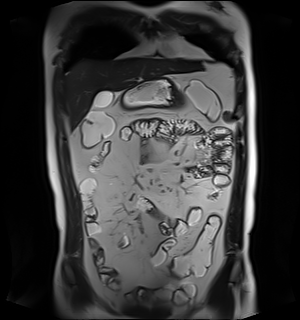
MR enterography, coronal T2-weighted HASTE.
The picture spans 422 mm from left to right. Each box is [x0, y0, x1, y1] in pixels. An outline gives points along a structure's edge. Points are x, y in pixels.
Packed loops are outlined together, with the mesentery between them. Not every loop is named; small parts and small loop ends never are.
This slice shows the stomach on both sides of the midline, the jejunum/ileum on both sides of the midline, the ascending colon on the patient's right, the transverse colon on both sides of the midline, the descending colon on the patient's left and the sigmoid colon.
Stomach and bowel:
- Stomach: box [120, 77, 186, 110]
- Jejunum/ileum: outline 86,178 94,178 97,182 97,185 89,196 89,198 97,210 96,221 100,226 101,230 93,237 104,251 104,264 114,268 118,272 117,278 120,281 121,286 119,290 112,290 100,280 97,269 93,262 93,251 89,246 88,237 85,231 85,214 82,205 82,198 79,192 79,185 81,181; outline 106,141 110,141 111,143 109,152 102,159 101,163 94,172 89,171 88,167 91,163 92,157 99,154 104,142; outline 153,117 165,120 175,117 191,119 206,132 216,126 223,126 231,130 233,151 231,157 231,169 228,175 231,181 227,186 221,189 222,192 217,200 212,201 207,197 210,192 215,189 210,176 195,178 191,173 184,170 185,167 194,166 198,162 208,157 209,151 207,149 198,149 194,146 196,141 200,139 199,135 186,133 180,136 175,144 168,151 169,144 167,142 157,141 151,138 149,141 152,145 153,152 155,152 159,158 164,159 160,163 144,164 139,163 141,155 140,137 133,132 128,140 122,140 118,137 119,131 124,126 128,127 130,123 134,120; box [118, 235, 130, 249]; box [124, 283, 196, 306]; outline 138,196 143,196 149,199 163,214 171,219 180,218 185,220 189,209 194,206 198,206 202,209 202,214 199,221 195,225 190,226 186,233 176,238 177,241 167,252 165,261 158,266 153,266 150,263 150,257 154,253 158,245 167,237 162,234 159,229 158,224 160,221 148,214 143,208 136,204
- Ascending colon: box [79, 120, 102, 148]
- Transverse colon: outline 91,110 101,110 114,119 116,127 113,133 107,138 102,140 102,131 94,123 84,119 87,113; outline 191,79 198,79 202,81 216,93 201,110 201,112 205,116 193,105 184,92 185,87
- Descending colon: outline 216,94 220,99 222,108 217,120 211,122 202,112 202,110; box [205, 214, 221, 224]
- Sigmoid colon: outline 205,223 207,225 221,224 213,244 212,262 206,273 201,277 197,277 192,274 180,279 173,277 168,267 171,260 175,256 187,252 193,246 198,234 202,229 202,226